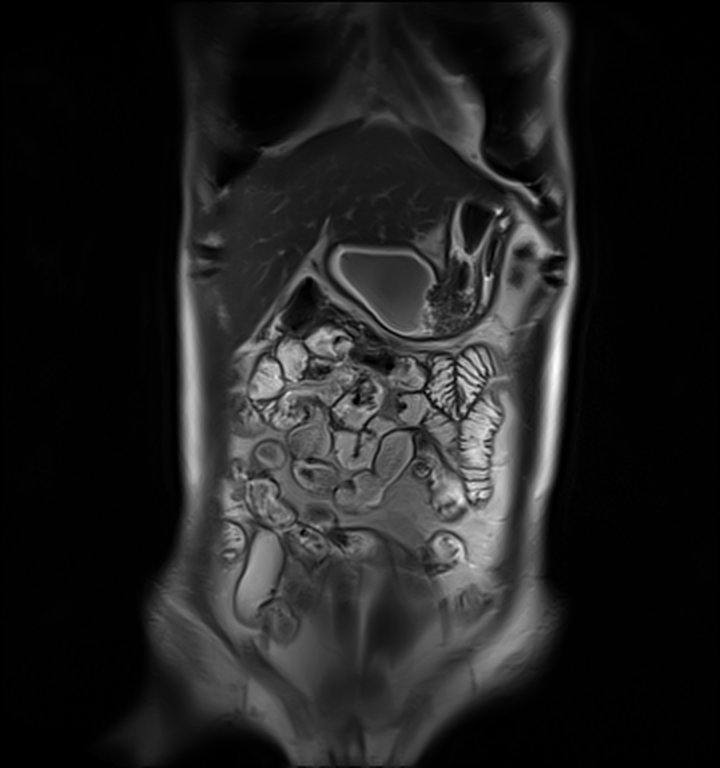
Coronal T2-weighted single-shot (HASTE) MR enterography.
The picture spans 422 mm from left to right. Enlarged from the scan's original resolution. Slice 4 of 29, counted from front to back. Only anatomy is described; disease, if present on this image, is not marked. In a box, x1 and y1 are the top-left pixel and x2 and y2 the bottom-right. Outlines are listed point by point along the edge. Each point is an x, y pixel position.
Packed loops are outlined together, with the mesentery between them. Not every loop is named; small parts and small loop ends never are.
Stomach: outline 462,196 503,200 515,216 515,227 501,258 495,303 473,329 443,341 408,341 380,327 328,281 324,252 338,240 411,244 438,270 443,270 446,220 454,202.
Small bowel, 2 separate parts: outline 286,336 296,340 337,340 342,356 382,374 391,372 396,365 392,352 419,356 441,350 457,354 474,342 483,342 501,356 501,369 487,382 487,389 495,392 501,402 503,421 493,436 493,493 485,505 468,507 457,521 440,519 430,505 428,488 409,473 387,486 377,507 346,513 334,505 329,493 302,489 292,479 289,459 274,469 271,473 281,495 302,518 310,506 325,506 335,512 340,526 371,528 391,546 383,557 373,561 342,559 327,573 314,571 307,578 313,603 299,612 297,635 287,643 278,643 261,627 242,623 234,611 234,586 250,543 250,514 230,497 228,464 232,458 247,460 260,440 284,441 281,431 267,425 253,437 240,435 236,398 246,389 254,358 268,344, not counting the area inside outline 340,470 343,470 344,472 347,472 349,474 349,477 347,479 342,479 341,481 338,481 338,476 340,475; box x1=420 y1=530 x2=465 y2=575.
The cecum occupies box x1=216 y1=520 x2=247 y2=565.
The transverse colon lies in 2 separate regions: outline 304,276 315,278 334,302 369,324 385,340 387,351 395,358 391,371 382,373 358,361 354,357 354,340 343,329 331,325 322,325 307,337 284,335 273,341 256,341 258,330 280,300; box x1=508 y1=242 x2=535 y2=287.
The descending colon lies at box x1=458 y1=586 x2=493 y2=617.